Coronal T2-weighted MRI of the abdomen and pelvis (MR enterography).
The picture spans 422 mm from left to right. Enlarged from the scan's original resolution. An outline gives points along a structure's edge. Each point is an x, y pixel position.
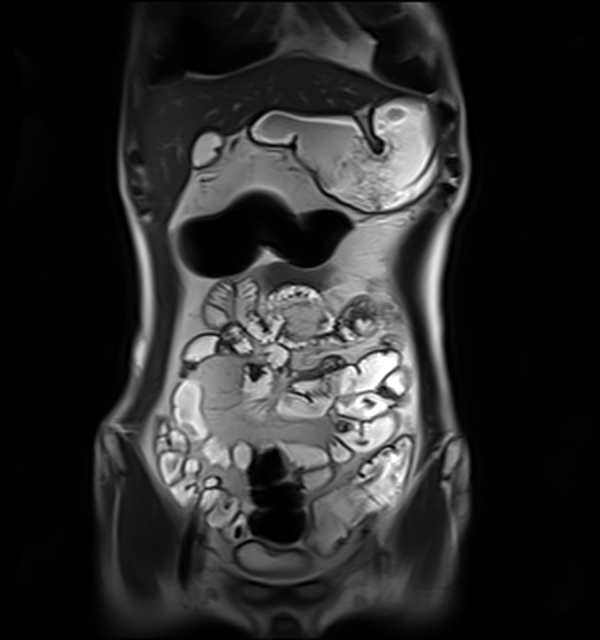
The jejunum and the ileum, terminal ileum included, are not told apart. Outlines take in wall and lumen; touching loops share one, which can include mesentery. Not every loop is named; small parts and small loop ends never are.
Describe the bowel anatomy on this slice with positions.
The stomach is seen at outline 396,96 419,96 431,104 441,128 441,173 417,203 395,213 370,215 336,203 316,187 312,176 294,159 289,149 256,145 246,133 252,118 268,108 285,108 302,114 349,112 367,132 370,108 380,100.
The small intestine (jejunum and ileum) lies at outline 272,262 283,262 300,272 322,268 331,272 331,285 323,290 323,303 290,301 283,310 289,329 298,336 313,336 326,308 339,314 354,296 367,294 374,300 391,302 397,312 397,323 391,331 401,340 401,363 407,368 411,383 397,406 399,427 389,443 371,453 356,453 347,463 336,465 333,479 325,487 306,493 304,497 300,486 288,481 292,479 292,474 288,473 292,468 286,465 284,452 274,444 301,442 323,446 334,431 332,422 327,417 282,419 272,409 288,383 281,377 275,380 271,395 263,402 267,406 265,413 246,407 240,391 242,364 257,362 260,359 259,347 251,357 226,353 202,361 189,377 197,380 203,388 201,411 209,431 228,446 245,440 261,450 251,460 247,471 242,473 235,467 222,469 208,463 200,451 200,444 191,444 189,453 201,462 199,477 219,476 223,487 241,500 244,512 249,512 247,537 226,541 219,531 206,525 199,509 182,507 172,499 160,479 152,442 156,420 160,416 172,419 170,394 182,379 178,373 182,348 194,336 210,331 200,315 208,290 224,278 253,276 258,268, not counting the area inside outline 378,330 387,330 379,338 379,347 366,351 353,363 346,361 339,353 328,353 309,369 292,367 294,352 319,346 322,342 351,344 371,338.
Transverse colon: outline 256,188 275,192 294,212 316,208 341,210 355,222 355,227 325,263 311,269 296,269 273,253 264,251 239,275 194,275 184,265 178,251 178,226 192,216 219,212 236,196.
Descending colon: outline 402,434 411,434 415,440 409,475 397,499 382,509 360,487 356,470 362,462 377,456.
Sigmoid colon: outline 270,446 277,446 283,452 287,466 285,481 299,486 306,508 316,496 355,476 359,487 381,511 368,515 351,532 349,539 327,557 314,553 301,539 280,545 252,535 248,529 248,514 254,506 248,497 246,472 252,460.